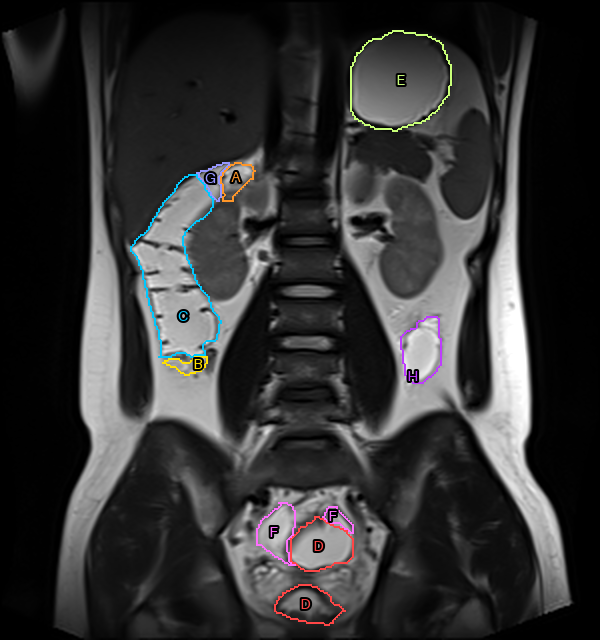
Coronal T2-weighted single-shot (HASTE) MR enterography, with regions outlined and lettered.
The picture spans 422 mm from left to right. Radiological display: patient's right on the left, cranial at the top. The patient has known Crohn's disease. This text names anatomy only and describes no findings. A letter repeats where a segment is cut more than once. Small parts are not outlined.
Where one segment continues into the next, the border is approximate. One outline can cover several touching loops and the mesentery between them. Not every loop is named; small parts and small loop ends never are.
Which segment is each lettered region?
A: duodenum
B: cecum
C: ascending colon
D: rectum
E: stomach
F: sigmoid colon
G: transverse colon
H: jejunum/ileum